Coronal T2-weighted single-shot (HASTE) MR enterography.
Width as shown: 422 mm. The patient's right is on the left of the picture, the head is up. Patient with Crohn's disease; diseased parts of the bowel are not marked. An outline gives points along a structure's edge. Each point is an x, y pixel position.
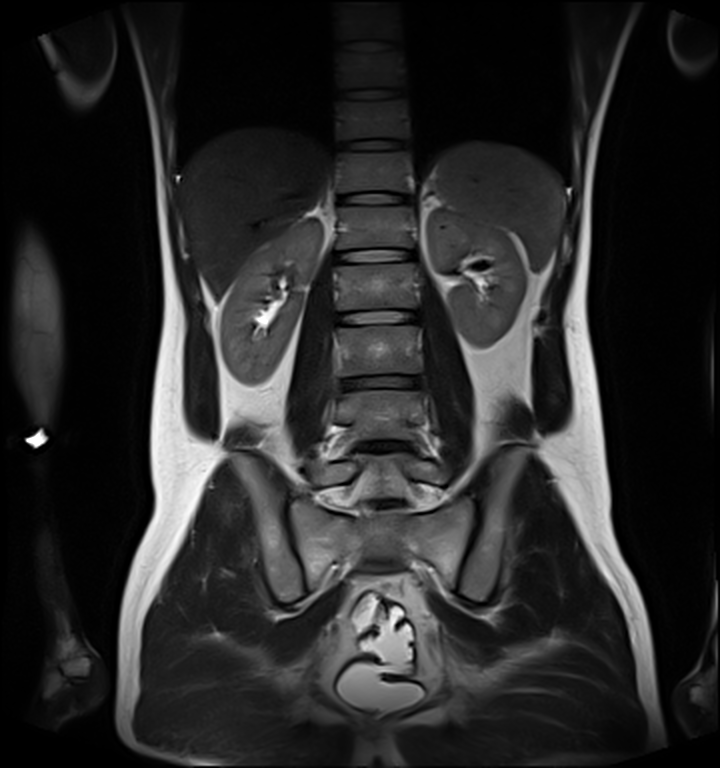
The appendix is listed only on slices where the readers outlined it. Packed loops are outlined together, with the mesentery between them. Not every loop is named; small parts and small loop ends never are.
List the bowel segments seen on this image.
Seen on this image: the small intestine, the sigmoid colon and the rectum.
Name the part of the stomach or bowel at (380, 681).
Rectum.
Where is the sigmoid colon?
Outline 388,598 399,602 405,608 407,615 402,615 397,619 388,617 382,621 388,613.
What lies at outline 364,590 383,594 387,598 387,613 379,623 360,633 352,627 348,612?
Small intestine.